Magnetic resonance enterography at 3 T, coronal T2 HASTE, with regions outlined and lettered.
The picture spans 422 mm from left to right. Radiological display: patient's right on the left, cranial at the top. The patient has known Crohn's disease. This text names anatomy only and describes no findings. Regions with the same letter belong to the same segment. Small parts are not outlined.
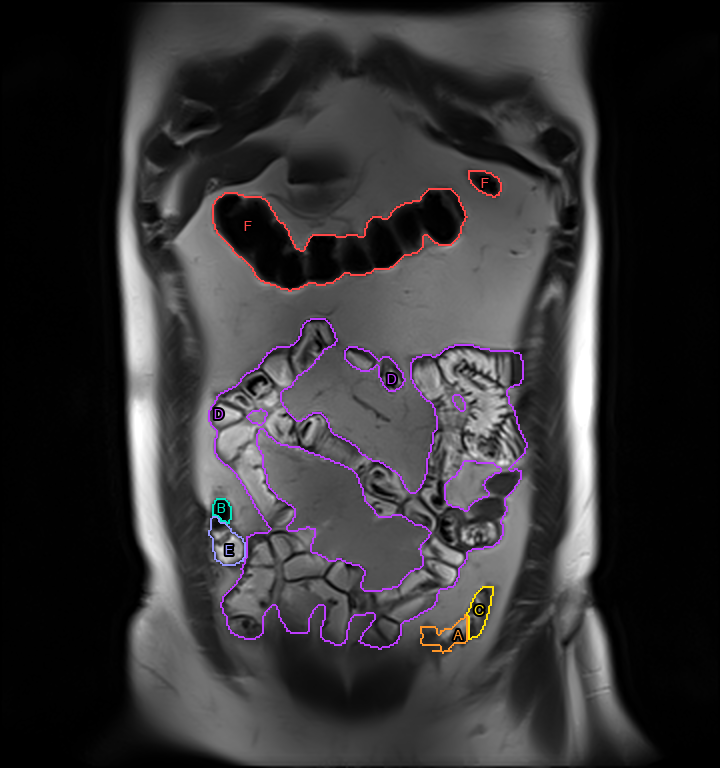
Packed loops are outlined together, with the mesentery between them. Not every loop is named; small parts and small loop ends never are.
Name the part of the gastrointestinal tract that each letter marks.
A: sigmoid colon
B: ascending colon
C: descending colon
D: small intestine
E: cecum
F: transverse colon